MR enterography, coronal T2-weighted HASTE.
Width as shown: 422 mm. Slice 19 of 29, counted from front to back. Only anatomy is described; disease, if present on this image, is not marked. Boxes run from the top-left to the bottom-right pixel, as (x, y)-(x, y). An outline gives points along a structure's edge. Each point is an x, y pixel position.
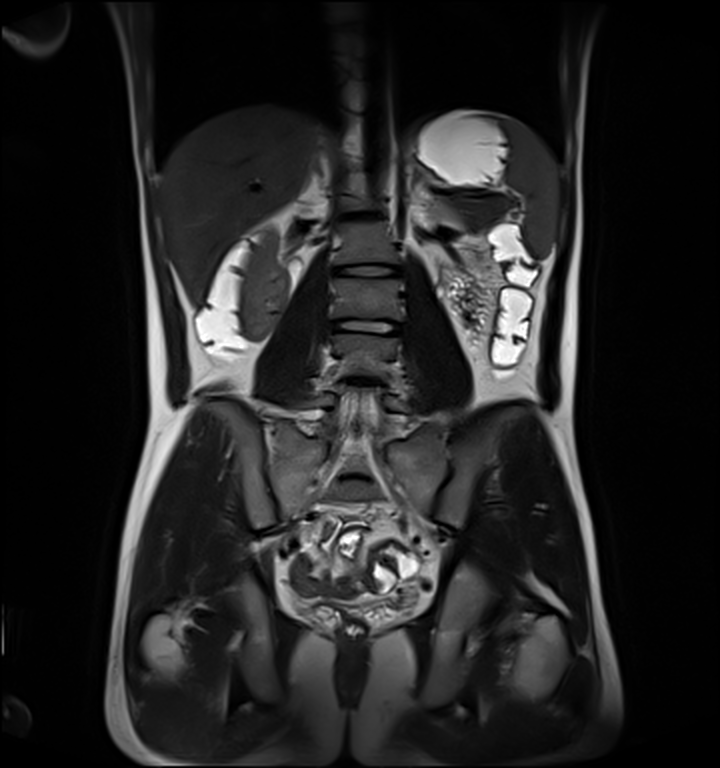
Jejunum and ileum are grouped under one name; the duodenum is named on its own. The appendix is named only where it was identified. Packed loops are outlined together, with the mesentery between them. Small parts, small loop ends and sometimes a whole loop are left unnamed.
{"stomach": "box (412, 108)-(511, 187)", "small intestine": "outline (386, 538) (399, 540) (421, 560) (417, 573) (409, 579) (398, 579) (391, 591) (353, 597) (322, 595) (317, 599) (302, 599) (290, 589) (288, 572) (298, 558) (305, 556) (311, 562) (309, 575) (316, 580) (321, 580) (326, 574) (332, 578) (357, 574) (366, 569) (370, 546); outline (328, 516) (337, 516) (339, 523) (345, 526) (344, 532) (365, 528) (367, 537) (353, 561) (342, 559) (337, 551) (324, 553) (315, 541) (310, 541) (310, 536) (320, 529); box (436, 262)-(489, 341)", "ascending colon": "outline (242, 238) (249, 238) (251, 242) (243, 268) (239, 308) (241, 333) (247, 340) (247, 347) (233, 361) (222, 361) (204, 353) (194, 335) (192, 318) (204, 303) (212, 276) (224, 254)", "descending colon": "box (486, 220)-(541, 379)", "sigmoid colon": "outline (338, 516) (342, 518) (349, 518) (350, 516) (352, 518) (365, 518) (367, 525) (344, 531) (346, 526) (340, 523)", "rectum": "box (338, 618)-(369, 641)"}